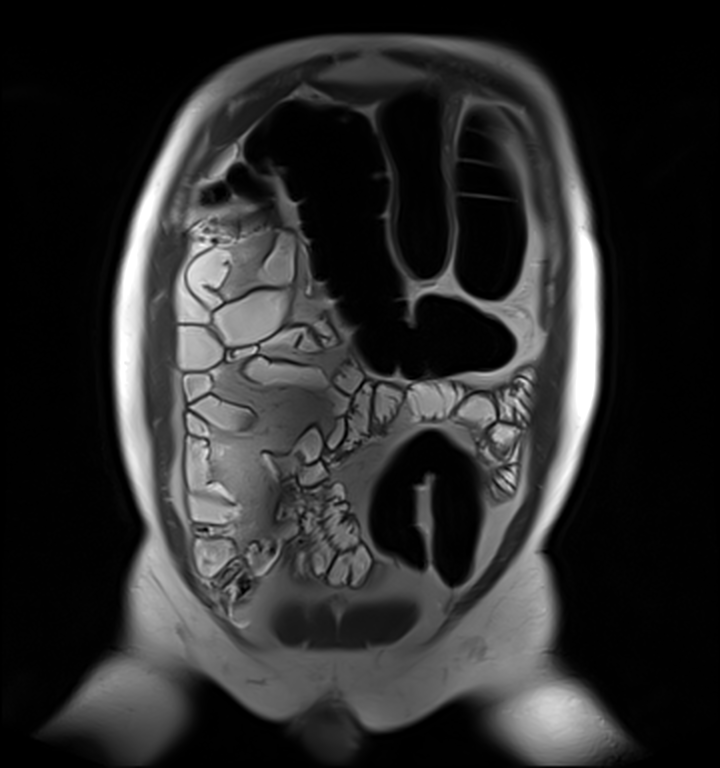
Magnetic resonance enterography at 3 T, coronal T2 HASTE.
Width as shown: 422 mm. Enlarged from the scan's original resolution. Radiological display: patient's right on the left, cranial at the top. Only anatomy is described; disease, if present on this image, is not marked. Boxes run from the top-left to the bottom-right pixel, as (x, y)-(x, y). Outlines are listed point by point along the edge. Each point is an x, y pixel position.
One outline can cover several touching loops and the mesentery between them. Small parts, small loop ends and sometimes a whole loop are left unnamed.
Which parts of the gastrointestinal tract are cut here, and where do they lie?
The slice passes through the stomach, the jejunum/ileum on both sides of the midline, the transverse colon on both sides of the midline and the sigmoid colon.
The stomach lies at box (378, 84)-(459, 279).
Jejunum/ileum: outline (238, 164) (247, 166) (256, 180) (271, 186) (279, 200) (281, 227) (293, 230) (303, 244) (299, 277) (313, 278) (323, 290) (317, 299) (306, 299) (301, 291) (297, 294) (299, 315) (309, 320) (318, 308) (327, 308) (343, 338) (337, 351) (314, 357) (314, 364) (331, 370) (342, 356) (351, 354) (370, 376) (380, 380) (409, 384) (410, 380) (451, 378) (474, 388) (503, 384) (524, 364) (535, 370) (533, 407) (523, 440) (519, 485) (515, 495) (503, 503) (492, 501) (488, 495) (490, 468) (476, 455) (474, 436) (465, 425) (449, 419) (414, 423) (405, 409) (383, 433) (368, 437) (331, 470) (331, 477) (345, 486) (351, 511) (361, 526) (361, 539) (377, 562) (369, 581) (357, 589) (330, 587) (321, 579) (300, 581) (290, 575) (283, 563) (278, 563) (251, 593) (234, 603) (210, 587) (194, 569) (192, 528) (184, 507) (180, 467) (184, 402) (180, 374) (174, 365) (170, 294) (174, 278) (188, 261) (186, 230) (192, 222) (202, 218) (235, 222) (262, 205) (239, 195) (213, 205) (202, 203) (202, 192) (221, 184), excluding the area inside outline (248, 264) (255, 264) (255, 281) (251, 285) (242, 285) (241, 281) (234, 279) (234, 272) (238, 266) and outline (228, 364) (235, 366) (250, 384) (301, 390) (313, 406) (311, 421) (293, 435) (284, 435) (277, 447) (264, 447) (257, 456) (273, 488) (269, 504) (271, 531) (247, 539) (240, 535) (244, 506) (214, 473) (214, 434) (245, 434) (258, 423) (253, 407) (222, 397) (216, 391) (218, 370).
Transverse colon: outline (290, 100) (314, 106) (343, 106) (361, 112) (373, 124) (381, 140) (389, 180) (383, 212) (387, 243) (405, 278) (410, 300) (428, 290) (464, 293) (452, 271) (458, 229) (454, 189) (456, 140) (464, 114) (470, 108) (481, 106) (491, 112) (497, 120) (497, 143) (517, 180) (527, 220) (527, 249) (515, 289) (501, 301) (477, 302) (480, 308) (501, 318) (515, 334) (515, 355) (503, 367) (427, 379) (386, 377) (368, 369) (352, 341) (352, 330) (342, 321) (336, 302) (328, 293) (326, 280) (312, 269) (300, 208) (284, 178) (275, 169) (258, 171) (244, 159) (246, 136) (280, 104).
The sigmoid colon is seen at box (368, 428)-(483, 589).